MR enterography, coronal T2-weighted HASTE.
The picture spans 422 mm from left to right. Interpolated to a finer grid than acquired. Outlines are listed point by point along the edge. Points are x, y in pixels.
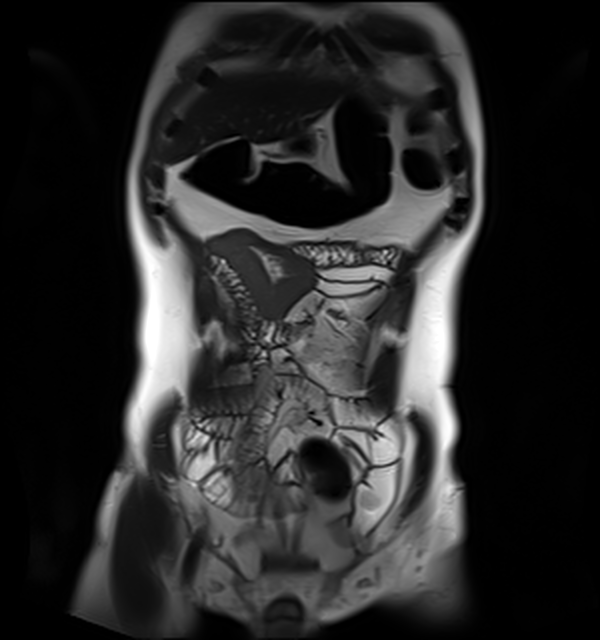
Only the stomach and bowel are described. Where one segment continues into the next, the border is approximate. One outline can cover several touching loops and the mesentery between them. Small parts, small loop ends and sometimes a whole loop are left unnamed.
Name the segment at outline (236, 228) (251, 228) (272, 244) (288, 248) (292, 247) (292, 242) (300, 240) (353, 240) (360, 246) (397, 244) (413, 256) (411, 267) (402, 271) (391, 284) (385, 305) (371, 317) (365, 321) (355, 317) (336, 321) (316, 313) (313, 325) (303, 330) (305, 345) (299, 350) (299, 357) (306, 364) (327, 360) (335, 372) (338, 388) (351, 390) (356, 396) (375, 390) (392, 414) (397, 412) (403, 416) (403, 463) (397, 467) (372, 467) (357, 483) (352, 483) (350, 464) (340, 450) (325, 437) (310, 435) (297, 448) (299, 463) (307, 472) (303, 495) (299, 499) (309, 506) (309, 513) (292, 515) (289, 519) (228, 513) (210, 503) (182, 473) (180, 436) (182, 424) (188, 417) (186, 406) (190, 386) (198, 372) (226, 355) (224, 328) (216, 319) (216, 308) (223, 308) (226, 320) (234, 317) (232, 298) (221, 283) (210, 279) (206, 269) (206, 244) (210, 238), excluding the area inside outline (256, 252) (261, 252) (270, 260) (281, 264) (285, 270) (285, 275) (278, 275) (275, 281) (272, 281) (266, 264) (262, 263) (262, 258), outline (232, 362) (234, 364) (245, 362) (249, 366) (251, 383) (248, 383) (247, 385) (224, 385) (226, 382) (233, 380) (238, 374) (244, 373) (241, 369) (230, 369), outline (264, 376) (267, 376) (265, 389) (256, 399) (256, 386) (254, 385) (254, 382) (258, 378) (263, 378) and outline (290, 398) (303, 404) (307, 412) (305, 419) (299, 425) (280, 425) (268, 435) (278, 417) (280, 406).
Jejunum/ileum.
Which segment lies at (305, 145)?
Stomach.
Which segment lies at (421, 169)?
Descending colon.
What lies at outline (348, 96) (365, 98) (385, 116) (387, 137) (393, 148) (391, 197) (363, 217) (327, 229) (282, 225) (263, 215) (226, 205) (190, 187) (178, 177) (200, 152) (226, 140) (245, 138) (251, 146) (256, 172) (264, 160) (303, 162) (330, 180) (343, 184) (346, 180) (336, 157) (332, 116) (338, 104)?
Transverse colon.
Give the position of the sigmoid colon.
Outline (308, 438) (323, 438) (335, 446) (349, 466) (352, 492) (372, 468) (401, 466) (401, 483) (393, 507) (375, 531) (355, 547) (338, 545) (326, 529) (328, 524) (348, 513) (352, 492) (346, 493) (339, 501) (328, 501) (312, 489) (312, 474) (302, 465) (298, 455) (300, 444).
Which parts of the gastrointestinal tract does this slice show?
This slice shows the stomach, the jejunum/ileum on both sides, the transverse colon on both sides, the descending colon on the left side and the sigmoid colon.